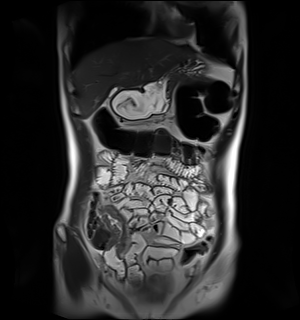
Bowel MRI (enterography), T2-weighted, coronal plane.
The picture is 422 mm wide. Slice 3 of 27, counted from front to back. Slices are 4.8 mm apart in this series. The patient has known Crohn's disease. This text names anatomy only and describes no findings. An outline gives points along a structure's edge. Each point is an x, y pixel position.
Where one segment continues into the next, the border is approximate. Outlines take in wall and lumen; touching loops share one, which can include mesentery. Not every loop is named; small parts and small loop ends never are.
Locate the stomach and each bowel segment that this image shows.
This slice shows the stomach on both sides of the midline, the small intestine on both sides of the midline, the cecum to the right of the midline, the ascending colon to the right of the midline, the transverse colon on both sides of the midline and the sigmoid colon to the left of the midline.
The stomach is seen at outline 190,57 201,58 208,65 209,72 197,77 182,77 172,90 171,105 165,114 151,116 148,119 143,120 128,121 122,117 117,117 112,112 110,99 120,89 139,88 144,84 156,80 165,71.
Small intestine: outline 104,149 110,149 122,157 130,155 145,159 153,156 163,156 179,160 186,166 201,166 203,170 199,180 207,185 209,189 206,193 200,195 201,199 205,201 208,205 208,208 205,212 208,219 204,220 207,226 205,234 202,236 198,243 194,245 182,246 172,258 175,265 169,274 155,273 151,275 143,283 139,290 135,287 133,282 127,276 123,281 117,282 115,279 115,273 111,268 106,266 102,258 101,253 105,250 108,243 110,242 111,235 108,224 101,220 102,215 100,208 103,205 110,205 112,202 108,200 105,187 103,185 100,186 95,181 94,167 96,164 106,165 109,162 98,156 99,151, not counting the area inside outline 128,165 131,167 132,171 134,174 134,177 142,178 143,179 142,181 133,181 132,180 128,182 122,182 121,181 122,179 127,178 127,174 128,173 127,166, outline 176,191 180,191 182,193 182,194 181,195 179,195 178,194 177,195 175,195 174,193, outline 153,229 155,230 155,235 153,237 153,240 157,244 161,244 166,246 173,246 174,247 180,246 180,247 179,248 170,248 169,247 158,246 156,244 149,244 142,233 143,232 151,232 and outline 138,255 139,255 141,257 145,266 150,271 150,273 149,274 148,274 142,268 142,267 137,258 137,256.
The cecum occupies outline 95,213 101,221 109,227 110,239 104,250 97,250 89,243 86,223 87,219.
The ascending colon is seen at outline 94,191 98,191 99,198 95,205 94,213 88,218 90,203 92,200 92,192.
The transverse colon lies in 2 separate regions: outline 103,106 107,107 113,114 114,118 119,120 121,124 126,128 151,129 160,126 168,130 174,137 182,140 187,144 208,148 212,156 210,159 202,160 194,165 186,165 179,159 163,155 144,157 128,154 126,156 122,156 112,149 102,146 91,128 92,117 95,112; outline 204,76 226,81 230,88 229,100 233,102 233,104 226,113 209,115 218,118 221,121 221,128 207,141 198,141 187,138 178,129 174,111 174,94 182,79, not counting the area inside outline 199,93 201,96 202,96 203,95 203,97 202,98 203,99 203,106 204,107 204,108 203,107 203,103 202,102 202,100 198,97 198,96 199,95 and outline 205,109 206,110 206,111 207,112 208,112 208,113 209,114 208,114 206,112 205,113 204,112 204,111 205,110.
The sigmoid colon occupies outline 206,236 211,236 214,238 212,242 210,240 209,241 208,239 205,241 208,246 208,250 202,255 196,254 191,262 182,266 179,263 179,260 182,255 182,248 184,246 194,246 201,241 205,241.